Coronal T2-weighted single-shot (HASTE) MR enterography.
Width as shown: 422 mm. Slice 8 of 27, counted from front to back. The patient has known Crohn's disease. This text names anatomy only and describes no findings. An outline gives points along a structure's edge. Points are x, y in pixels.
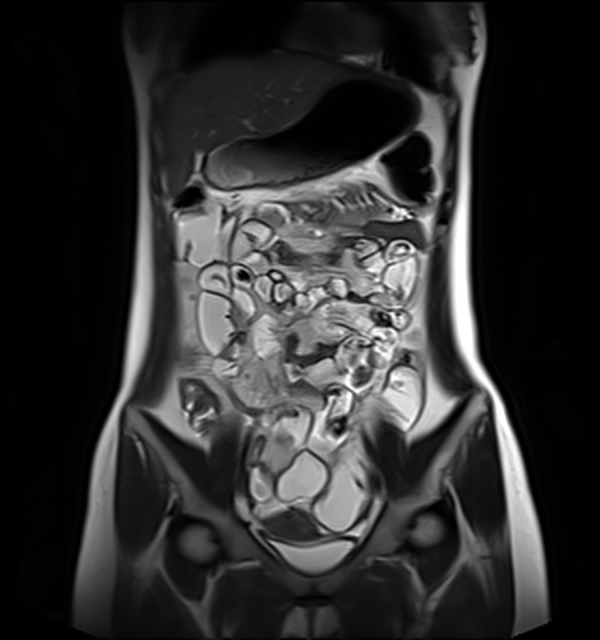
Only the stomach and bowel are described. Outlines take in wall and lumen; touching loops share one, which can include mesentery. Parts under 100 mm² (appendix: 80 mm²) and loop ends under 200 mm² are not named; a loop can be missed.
The stomach is seen at outline 352,78 385,78 407,86 421,102 419,121 363,163 283,189 254,187 222,191 204,179 202,162 212,148 240,138 283,130 297,122 332,86.
The small intestine appears in 2 parts: outline 180,376 201,378 213,390 215,399 221,402 217,423 201,439 192,435 192,428 188,425 188,414 182,407 178,389; outline 368,182 381,190 386,198 395,200 398,206 409,208 423,230 423,247 417,250 417,281 407,304 411,323 399,334 393,361 373,374 371,391 357,398 349,416 353,429 345,445 337,452 331,466 331,477 321,493 305,501 282,501 272,497 258,503 248,493 250,450 256,438 265,438 259,461 273,474 287,466 292,456 304,447 294,445 279,429 272,427 274,418 285,416 288,412 284,408 294,404 317,412 324,403 321,395 292,391 288,385 282,362 288,357 290,336 297,338 295,351 298,354 313,352 320,344 334,341 326,331 330,320 310,313 294,319 289,325 280,323 275,330 281,342 279,353 260,359 248,347 237,360 241,368 239,375 216,379 212,373 212,364 216,360 206,353 196,327 196,300 200,293 196,276 210,264 230,265 228,246 234,239 234,228 250,217 250,208 256,200 275,198 286,204 321,204 332,190 349,188 352,184 365,186, excluding the area inside outline 336,210 344,214 357,212 379,217 362,223 353,237 349,233 336,237 333,240 335,247 329,253 300,253 290,249 285,241 270,243 267,251 270,254 279,254 280,268 303,268 308,262 335,264 349,250 353,263 367,274 371,282 369,291 356,291 343,273 334,273 317,285 282,277 280,270 270,263 268,256 256,251 261,250 272,239 280,226 289,224 292,216 298,222 329,220, outline 256,300 259,300 260,302 263,302 264,304 271,306 275,313 268,313 267,311 264,311 263,313 258,313 258,302 and outline 346,304 361,304 362,306 367,306 367,311 358,313 353,318 353,323 351,325 330,319 332,314 341,310.
The appendix is seen at outline 228,388 233,390 237,399 248,410 250,408 261,408 265,417 263,419 261,417 248,417 245,413 242,413 234,405 232,398 228,395 228,392 226,391.
The transverse colon lies in 2 separate regions: outline 192,182 201,182 209,197 221,202 228,212 241,212 235,218 233,239 227,246 229,265 210,263 198,269 176,255 172,210 180,194; outline 412,130 423,132 431,142 435,187 433,201 423,209 392,193 380,163 380,156.
Descending colon: outline 400,348 419,350 427,366 425,413 419,425 409,433 392,425 390,408 380,399 386,372 396,361 396,352.
Sigmoid colon: outline 352,452 359,454 367,468 369,501 361,519 351,529 338,533 316,521 310,504 326,489 332,477 332,466.